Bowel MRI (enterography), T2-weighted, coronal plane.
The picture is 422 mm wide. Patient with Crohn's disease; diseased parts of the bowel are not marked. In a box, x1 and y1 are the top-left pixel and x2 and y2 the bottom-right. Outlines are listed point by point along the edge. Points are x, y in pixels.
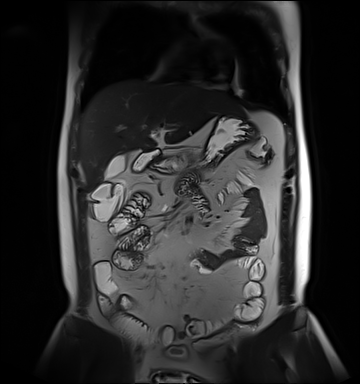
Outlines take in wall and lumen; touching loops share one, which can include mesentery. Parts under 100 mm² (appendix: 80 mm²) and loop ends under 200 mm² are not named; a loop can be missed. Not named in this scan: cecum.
The slice passes through the stomach on both sides of the midline, the small intestine on both sides of the midline, the ascending colon on the patient's right, the transverse colon on both sides of the midline, the descending colon on the patient's left and the sigmoid colon.
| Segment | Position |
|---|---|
| stomach | outline 222,115 239,116 251,121 258,128 258,138 233,150 216,166 201,171 164,174 147,169 141,173 132,172 131,164 133,160 143,151 159,148 164,155 172,155 181,150 190,148 200,152 215,121 |
| small intestine | outline 138,190 149,193 152,198 149,209 140,220 140,222 148,226 153,233 151,243 143,252 143,260 137,269 123,270 114,265 112,267 112,279 118,288 109,297 110,299 115,301 120,294 130,295 135,300 135,305 130,312 155,330 164,325 171,325 177,332 182,331 185,326 183,318 185,314 202,320 218,319 224,322 212,332 196,337 185,337 165,347 159,343 146,346 122,335 99,311 96,302 96,288 93,280 92,265 98,260 110,259 116,247 116,243 115,238 107,229 107,222 122,208 128,200 128,197; outline 189,172 200,173 199,187 210,204 210,215 208,217 200,219 190,200 187,197 178,196 173,190 175,181; outline 250,187 258,188 267,221 267,234 260,240 257,253 257,256 263,261 266,269 261,283 263,286 263,296 267,304 264,307 264,311 261,313 260,316 262,317 258,316 251,320 247,320 238,319 233,314 234,306 245,300 242,288 248,280 247,271 238,266 234,260 228,260 209,274 201,274 195,268 190,266 189,261 200,248 204,248 217,255 227,249 233,248 233,236 248,220 247,218 242,217 241,214 247,202 243,193 |
| ascending colon | outline 105,181 115,183 107,210 106,222 100,222 91,219 88,204 91,200 91,192 |
| transverse colon | outline 123,181 126,187 127,200 121,208 107,221 108,210 114,194 115,184 116,182; outline 242,168 249,170 254,182 253,184 247,187 239,194 227,195 223,204 219,204 217,194 228,182 234,179 237,171; outline 261,136 264,136 267,139 267,142 270,146 262,163 264,167 262,167 262,165 257,161 250,160 245,153 245,150 |
| descending colon | outline 233,317 238,320 247,321 252,321 258,317 261,318 261,319 259,323 256,325 241,325 235,324 232,321; outline 270,147 272,148 274,152 274,156 271,162 265,167 263,163 267,156 267,152 |
| sigmoid colon | box x1=164 y1=344 x2=189 y2=360; outline 227,323 233,323 235,325 241,326 257,325 257,326 239,326 238,329 232,333 231,340 224,347 224,345 215,347 209,358 201,358 198,351 192,347 192,343 199,338 211,336 217,329 |